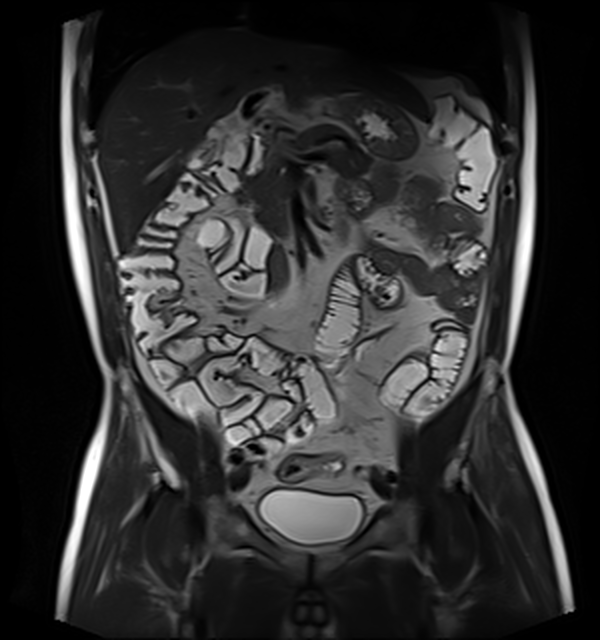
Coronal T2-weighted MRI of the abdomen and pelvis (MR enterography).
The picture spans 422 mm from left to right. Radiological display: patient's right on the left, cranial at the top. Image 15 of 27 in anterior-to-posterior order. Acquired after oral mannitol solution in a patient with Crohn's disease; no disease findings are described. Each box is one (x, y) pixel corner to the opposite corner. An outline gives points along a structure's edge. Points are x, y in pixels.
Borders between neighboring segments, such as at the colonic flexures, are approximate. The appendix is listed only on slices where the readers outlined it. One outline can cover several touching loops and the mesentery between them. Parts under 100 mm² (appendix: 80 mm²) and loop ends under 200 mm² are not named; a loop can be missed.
The slice passes through the stomach, the duodenum on both sides of the midline, the jejunum/ileum on both sides of the midline, the cecum on the patient's right, the ascending colon on the patient's right, the transverse colon on the patient's left, the descending colon on the patient's left and the sigmoid colon.
The stomach lies at box (324, 96) to (419, 161).
The duodenum lies in 2 separate regions: box (244, 130) to (265, 175); box (336, 176) to (373, 217).
Jejunum/ileum, 4 separate parts: outline 414,176 441,180 445,186 441,199 465,206 481,222 477,239 487,248 489,259 481,272 477,315 469,329 459,319 450,317 431,295 418,295 398,273 397,277 403,284 401,307 380,311 363,296 359,343 341,371 327,376 337,400 337,415 327,423 318,423 313,433 297,445 284,445 277,453 269,455 254,455 243,447 230,447 222,437 220,424 213,417 192,419 174,407 146,361 146,358 160,355 160,344 172,338 201,338 213,332 216,326 225,326 240,336 257,334 270,344 294,354 311,354 314,351 314,332 326,307 330,278 344,258 365,252 372,244 383,244 398,252 417,254 430,266 439,266 446,256 441,251 428,249 428,240 418,233 416,218 402,201 404,186, not counting the area inside outline 244,368 249,368 264,378 275,378 279,393 268,393 249,381 242,381 238,372; outline 180,292 189,302 189,309 185,310 181,319 162,321 148,315 148,302 166,294 175,298; box (194, 218) to (289, 299); outline 446,326 455,326 469,338 469,355 449,393 423,421 410,421 404,413 403,403 399,409 384,407 378,399 378,386 384,376 396,362 412,352 427,356 438,332.
The cecum lies at outline 186,310 195,310 199,323 183,335 160,343 157,357 144,357 136,345 130,324 137,324 150,316 162,322 177,322 182,319.
The ascending colon is seen at outline 238,132 249,136 247,157 243,162 243,185 235,193 220,193 209,211 194,215 183,226 181,239 175,248 175,271 183,282 181,291 175,297 166,293 148,301 145,311 149,317 128,323 126,316 130,308 124,305 120,291 116,269 118,256 134,249 134,240 142,224 158,209 160,200 176,183 178,174 184,168 203,166 219,158 220,142 226,136 233,138.
The transverse colon occupies outline 442,96 453,96 461,107 455,110 445,131 435,141 430,141 428,126 436,109 436,102.
The descending colon lies in 2 separate regions: outline 440,316 449,316 459,320 469,331 460,331 455,325 446,325 437,332 437,335 432,333 428,324; outline 462,106 491,128 499,156 499,169 483,213 472,211 452,197 460,164 449,147 436,143 456,110.
Sigmoid colon, 2 separate parts: box (274, 452) to (345, 483); outline 384,330 389,330 385,337 363,354 361,363 356,363 354,348 364,338.